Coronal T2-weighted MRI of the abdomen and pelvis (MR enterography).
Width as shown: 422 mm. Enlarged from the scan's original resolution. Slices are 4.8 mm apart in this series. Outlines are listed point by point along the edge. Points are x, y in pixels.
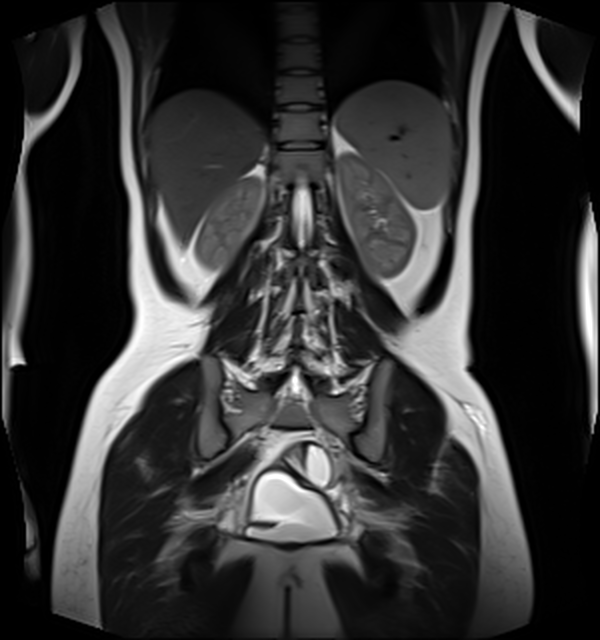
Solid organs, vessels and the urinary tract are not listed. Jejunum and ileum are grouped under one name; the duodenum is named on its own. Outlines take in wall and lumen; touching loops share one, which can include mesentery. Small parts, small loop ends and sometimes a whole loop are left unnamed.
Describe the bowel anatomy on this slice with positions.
The slice passes through the sigmoid colon and the rectum.
The sigmoid colon occupies outline (308, 440) (323, 446) (331, 458) (333, 479) (327, 489) (318, 489) (308, 483) (300, 466) (288, 459) (287, 453) (281, 457) (278, 455) (275, 459) (264, 459) (262, 455) (266, 442) (277, 442) (285, 450) (298, 442).
The rectum is seen at outline (286, 454) (287, 459) (295, 464) (297, 473) (329, 498) (339, 522) (339, 533) (335, 537) (307, 545) (278, 545) (244, 535) (248, 496) (254, 478) (264, 468) (276, 462) (281, 464) (282, 456).